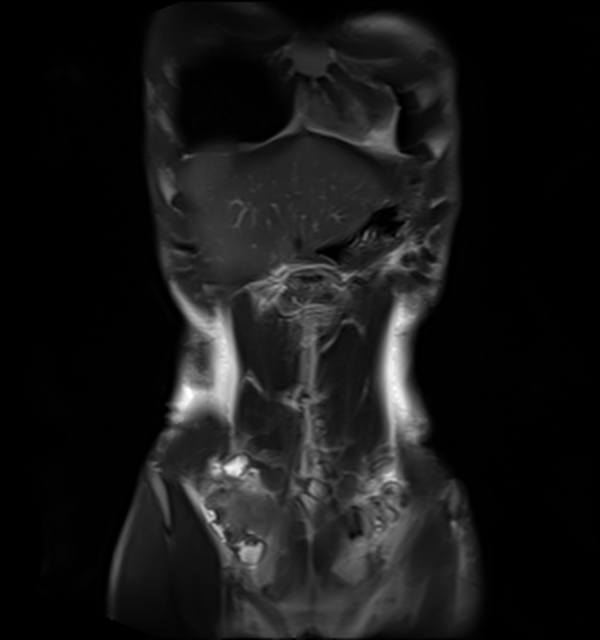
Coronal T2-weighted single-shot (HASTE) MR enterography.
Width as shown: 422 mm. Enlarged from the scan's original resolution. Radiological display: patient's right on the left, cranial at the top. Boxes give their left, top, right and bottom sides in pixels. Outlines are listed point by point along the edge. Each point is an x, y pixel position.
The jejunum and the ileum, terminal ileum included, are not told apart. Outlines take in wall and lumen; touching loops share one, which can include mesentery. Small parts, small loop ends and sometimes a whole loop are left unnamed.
Seen on this image: the stomach, the small intestine (jejunum and ileum) on both sides, the cecum on the right side and the sigmoid colon.
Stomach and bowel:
- Stomach: outline (386, 202) (403, 204) (419, 218) (395, 251) (372, 261) (363, 269) (336, 269) (316, 257) (318, 244) (351, 234) (362, 220)
- Small intestine (jejunum and ileum): outline (222, 454) (247, 454) (279, 474) (279, 481) (273, 489) (281, 494) (277, 507) (283, 516) (283, 535) (275, 557) (268, 553) (263, 535) (254, 539) (249, 533) (238, 533) (232, 522) (220, 515) (219, 507) (208, 509) (204, 505) (210, 496) (234, 492) (247, 496) (252, 493) (242, 489) (237, 479) (210, 479) (208, 466); box left=280, top=268, right=341, bottom=311; outline (354, 444) (363, 448) (359, 471) (355, 474) (355, 493) (347, 501) (340, 501) (338, 480) (330, 481) (325, 475) (320, 475) (327, 484) (329, 493) (317, 501) (304, 495) (304, 478) (310, 475) (306, 469) (308, 454) (330, 450) (339, 452), not counting the area inside outline (336, 466) (339, 466) (339, 469) (342, 472) (345, 472) (343, 474) (343, 477) (340, 477) (339, 479) (338, 479) (338, 472) (336, 471); box left=312, top=414, right=339, bottom=445
- Cecum: box left=196, top=478, right=237, bottom=495; outline (216, 508) (219, 508) (219, 515) (240, 536) (249, 534) (254, 540) (265, 540) (267, 551) (255, 565) (242, 567) (236, 561) (234, 552) (228, 547) (224, 534) (220, 531) (220, 522) (212, 513)
- Sigmoid colon: outline (386, 482) (395, 482) (401, 488) (403, 511) (381, 531) (372, 529) (367, 537) (350, 539) (346, 535) (343, 553) (335, 567) (318, 573) (314, 565) (314, 542) (318, 534) (336, 514) (343, 516) (348, 506) (363, 506) (368, 496) (377, 494)